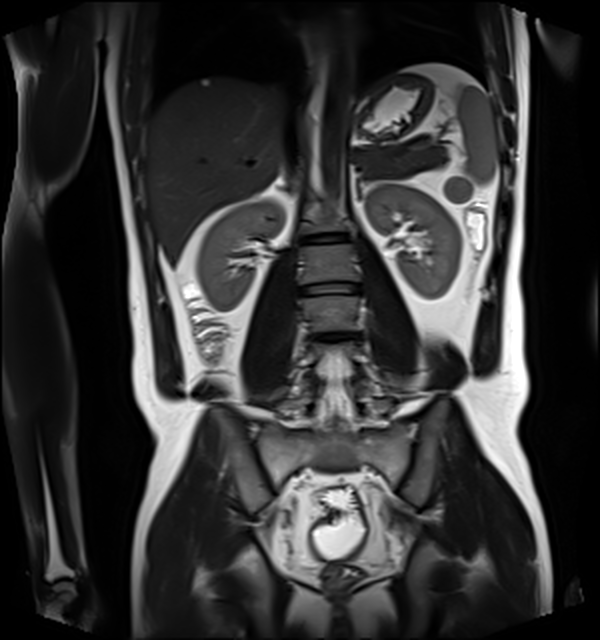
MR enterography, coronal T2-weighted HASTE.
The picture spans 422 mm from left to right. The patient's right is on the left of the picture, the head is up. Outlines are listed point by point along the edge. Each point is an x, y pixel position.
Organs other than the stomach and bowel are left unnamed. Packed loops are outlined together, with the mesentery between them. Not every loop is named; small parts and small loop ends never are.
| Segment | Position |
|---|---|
| stomach | outline 400,74 419,74 433,82 435,99 425,119 409,135 395,141 374,143 358,139 354,133 356,116 382,84 |
| cecum | outline 210,344 223,346 223,355 215,367 208,367 198,355 200,348 |
| ascending colon | outline 184,284 195,284 201,292 201,299 213,310 213,315 229,324 229,339 224,339 223,343 210,343 205,347 194,345 196,338 188,323 184,300 180,297 |
| descending colon | outline 472,202 487,204 487,243 479,259 474,257 470,249 466,226 462,223 462,210 |
| sigmoid colon | outline 340,484 349,484 359,490 363,509 324,511 314,505 314,490 |
| rectum | outline 352,510 363,510 369,522 367,543 359,557 351,562 363,568 367,575 343,593 328,595 318,577 326,564 310,555 308,530 318,516 |